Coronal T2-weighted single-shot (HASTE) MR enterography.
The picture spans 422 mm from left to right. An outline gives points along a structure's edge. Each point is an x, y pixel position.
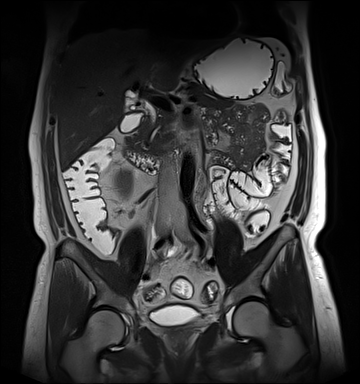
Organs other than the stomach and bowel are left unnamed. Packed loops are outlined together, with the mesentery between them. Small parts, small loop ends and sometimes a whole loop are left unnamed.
Seen on this image: the stomach, the duodenum on both sides of the midline, the small intestine (jejunum and ileum) on both sides of the midline, the cecum on the patient's right, the ascending colon on the patient's right, the transverse colon on both sides of the midline, the descending colon on the patient's left and the sigmoid colon on both sides of the midline.
The stomach occupies outline 239,36 248,36 263,42 271,49 275,58 273,72 265,90 256,97 244,101 229,99 210,93 203,88 192,73 192,65 197,59 203,57 210,50 225,44 230,39.
The duodenum lies in 3 separate regions: outline 137,109 144,110 145,112 145,114 141,118 140,126 133,132 122,133 118,130 117,126 120,121 125,115 125,113; outline 182,143 184,144 183,151 177,157 172,167 162,174 147,174 137,170 120,152 122,148 132,147 157,156 162,156 170,152 171,148 177,147; outline 199,114 205,114 212,124 215,126 218,134 218,141 215,145 211,146 207,143 206,134 209,134 210,132 202,122 201,118 198,116.
Small intestine (jejunum and ileum), 2 separate parts: outline 174,234 177,235 182,246 181,252 165,262 157,262 150,266 150,251 153,250 157,252 166,245 170,246 173,243; outline 257,102 265,103 271,114 270,119 264,125 266,128 264,146 271,157 275,154 278,157 276,164 280,174 280,184 274,187 268,196 265,196 261,202 262,204 269,205 268,209 261,207 251,211 242,223 236,223 221,216 217,210 212,214 216,227 214,230 211,230 205,221 202,210 206,193 205,170 207,169 207,162 212,153 210,149 226,151 231,144 231,135 225,133 219,128 217,129 210,118 205,113 201,113 200,110 205,106 223,110 236,104 247,106.
The cecum is seen at outline 105,219 108,220 109,226 120,229 122,233 114,251 108,257 102,256 91,243 86,240 77,223 79,222 92,224.
Ascending colon: outline 78,157 81,161 89,163 95,169 100,170 98,180 101,194 108,210 108,217 101,221 92,223 77,222 73,215 61,174 68,169.
The transverse colon appears in 2 parts: outline 107,136 114,137 115,143 112,157 106,168 101,170 95,168 89,162 81,160 79,156 84,151; outline 278,60 284,62 286,76 293,82 292,91 282,98 274,98 270,95 270,86 275,76 276,62.
The descending colon is seen at outline 278,108 284,108 286,112 289,112 292,126 291,166 286,184 281,180 278,167 279,157 270,150 268,139 269,123 272,122.
The sigmoid colon lies in 4 separate regions: outline 155,283 161,283 166,292 166,295 162,300 150,303 144,300 143,291 146,287; outline 177,275 186,276 192,281 194,291 191,300 183,300 171,295 169,284 173,279 172,278; outline 208,279 219,282 220,289 213,302 203,304 199,296 204,282; outline 261,208 270,211 271,221 260,237 247,237 243,231 245,219 251,212.